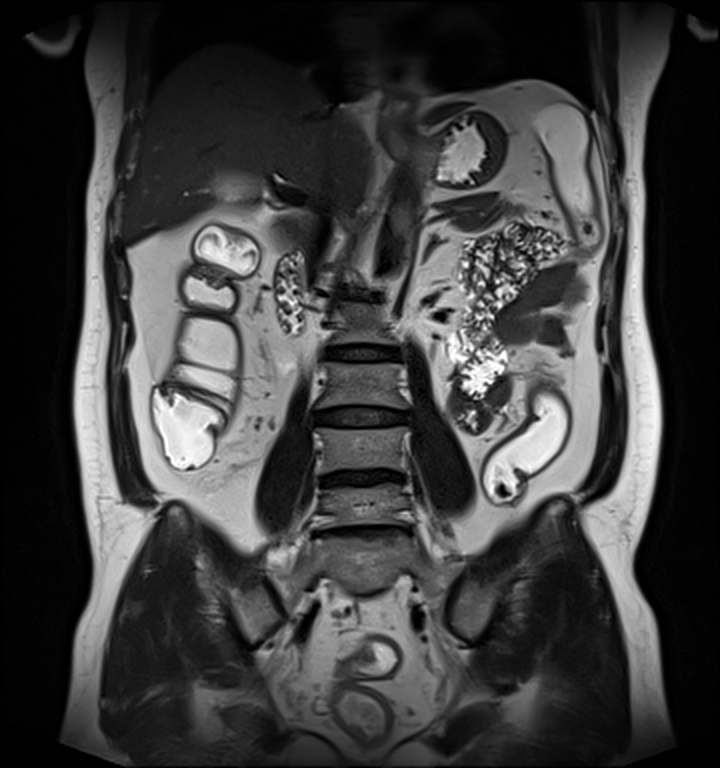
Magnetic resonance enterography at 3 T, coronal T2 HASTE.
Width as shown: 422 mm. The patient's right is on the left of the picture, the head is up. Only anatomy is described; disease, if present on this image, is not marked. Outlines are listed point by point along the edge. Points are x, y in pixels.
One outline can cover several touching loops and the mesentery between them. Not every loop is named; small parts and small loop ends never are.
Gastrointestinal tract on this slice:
- Stomach: outline 466,110 483,110 497,120 507,136 507,155 497,175 483,187 440,189 430,177 436,157 434,134
- Duodenum: outline 294,250 305,258 305,327 301,335 288,337 282,333 274,313 272,270 282,254
- Small intestine: outline 514,210 536,224 561,232 569,240 581,297 573,305 554,305 545,310 563,320 565,355 539,343 513,350 511,365 519,372 511,400 513,421 499,431 490,429 481,435 468,435 448,411 452,366 444,353 444,340 458,327 464,309 464,296 454,279 454,268 464,238 481,234 496,218
- Ascending colon: outline 206,224 225,224 249,232 261,248 261,263 253,277 239,286 239,305 233,316 243,340 241,395 235,413 219,434 213,457 203,467 176,471 164,459 160,438 150,423 148,394 172,361 174,336 184,311 176,284 190,263 190,242
- Descending colon: outline 536,378 551,380 567,398 573,416 571,435 559,457 529,480 525,497 515,507 496,507 480,489 480,464 492,444 524,423 528,415 526,392; outline 562,108 579,114 591,136 591,171 601,202 605,235 601,247 585,259 576,257 570,245 568,226 552,193 546,158 534,127 540,114
- Sigmoid colon: outline 374,632 376,634 385,634 389,637 380,639 373,647 365,651 356,651 354,653 360,647 362,638 366,634 373,634
- Rectum: outline 384,638 399,644 403,663 391,679 361,682 383,694 395,716 389,737 368,749 358,745 334,721 330,696 338,681 336,664 356,652 373,648